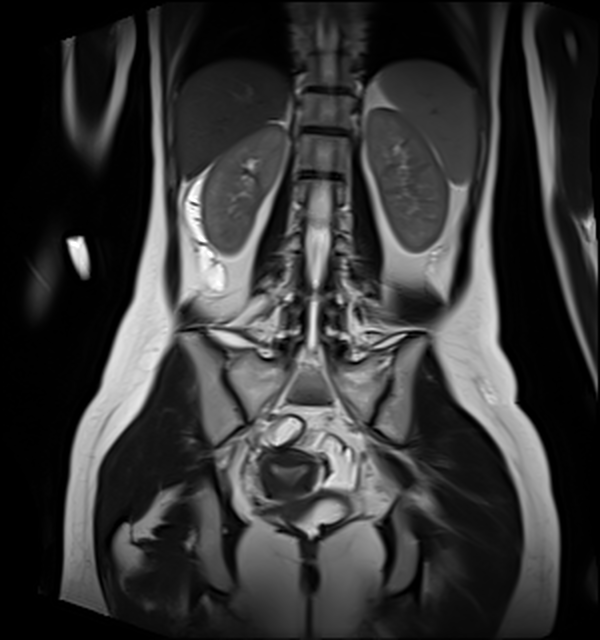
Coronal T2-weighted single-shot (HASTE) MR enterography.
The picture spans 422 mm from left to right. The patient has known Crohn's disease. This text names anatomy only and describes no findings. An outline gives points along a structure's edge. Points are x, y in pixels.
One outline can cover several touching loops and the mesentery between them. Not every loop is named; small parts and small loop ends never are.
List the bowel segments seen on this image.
The slice passes through the ascending colon on the right side, the sigmoid colon on both sides and the rectum.
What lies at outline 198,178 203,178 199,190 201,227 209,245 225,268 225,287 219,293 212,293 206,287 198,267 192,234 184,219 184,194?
Ascending colon.
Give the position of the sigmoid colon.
Outline 286,414 301,416 305,420 306,434 310,430 323,430 339,436 351,446 359,466 359,487 355,491 326,487 326,468 315,453 308,453 297,445 270,445 266,441 268,428.